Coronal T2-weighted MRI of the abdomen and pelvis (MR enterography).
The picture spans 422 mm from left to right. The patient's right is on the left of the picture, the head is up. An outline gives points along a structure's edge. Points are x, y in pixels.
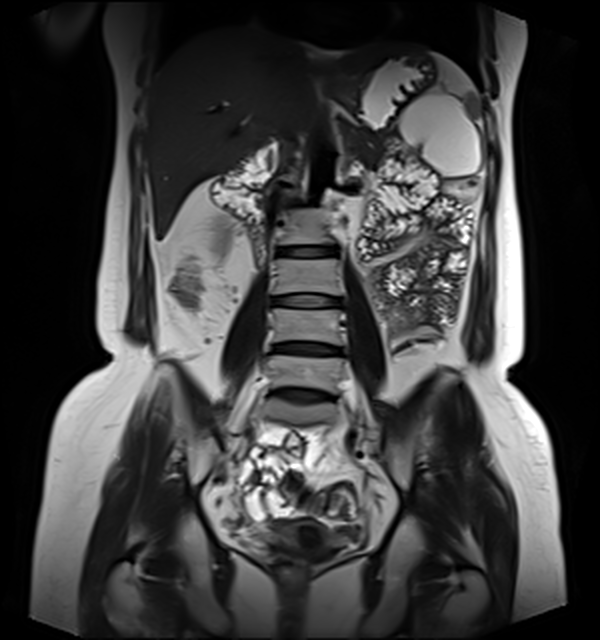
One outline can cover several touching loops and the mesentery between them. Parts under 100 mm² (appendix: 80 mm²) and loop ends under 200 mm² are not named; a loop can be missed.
Seen on this image: the stomach to the left of the midline, the duodenum, the small bowel on both sides of the midline, the cecum to the right of the midline, the ascending colon to the right of the midline, the transverse colon to the left of the midline, the descending colon to the left of the midline, the sigmoid colon and the rectum.
Bowel segments:
- Stomach: outline (402, 54) (429, 54) (437, 66) (437, 79) (406, 105) (389, 127) (372, 131) (352, 115) (350, 108) (356, 103) (358, 88) (370, 70) (386, 58)
- Duodenum: outline (268, 138) (277, 142) (279, 155) (273, 177) (261, 190) (267, 257) (263, 267) (256, 271) (252, 267) (254, 250) (246, 226) (216, 207) (210, 201) (208, 188) (212, 180) (233, 168)
- Small bowel: outline (266, 424) (285, 424) (294, 430) (317, 434) (323, 444) (323, 459) (315, 469) (296, 465) (279, 480) (277, 489) (295, 506) (289, 517) (258, 523) (246, 515) (240, 503) (236, 476) (242, 458); outline (390, 138) (399, 138) (406, 150) (419, 154) (441, 178) (441, 191) (462, 204) (469, 204) (475, 214) (459, 311) (449, 329) (442, 329) (435, 323) (390, 327) (372, 303) (368, 274) (372, 266) (389, 262) (398, 254) (390, 253) (362, 265) (356, 253) (368, 182) (360, 175) (362, 170) (357, 165) (351, 171) (350, 166) (354, 160) (359, 160) (373, 168) (382, 159)
- Cecum: outline (172, 278) (201, 284) (205, 288) (205, 295) (201, 298) (201, 311) (197, 315) (182, 313) (166, 297) (166, 284)
- Ascending colon: outline (186, 258) (195, 258) (199, 266) (199, 281) (201, 283) (184, 281) (181, 277) (174, 277) (178, 266)
- Transverse colon: outline (438, 94) (457, 96) (463, 104) (465, 115) (428, 135) (419, 149) (415, 145) (408, 145) (400, 133) (402, 116) (412, 104)
- Descending colon: outline (418, 324) (435, 324) (441, 328) (447, 338) (447, 345) (435, 363) (412, 371) (392, 361) (388, 349) (388, 330); outline (464, 116) (483, 132) (483, 181) (477, 199) (471, 203) (462, 203) (446, 195) (442, 191) (442, 178) (418, 153) (428, 136)
- Sigmoid colon: outline (290, 470) (301, 472) (305, 476) (305, 483) (314, 490) (340, 480) (353, 482) (359, 498) (357, 519) (328, 519) (296, 509) (278, 489) (280, 480)
- Rectum: outline (272, 558) (283, 558) (294, 566) (305, 566) (307, 573) (297, 583) (286, 583) (276, 575)